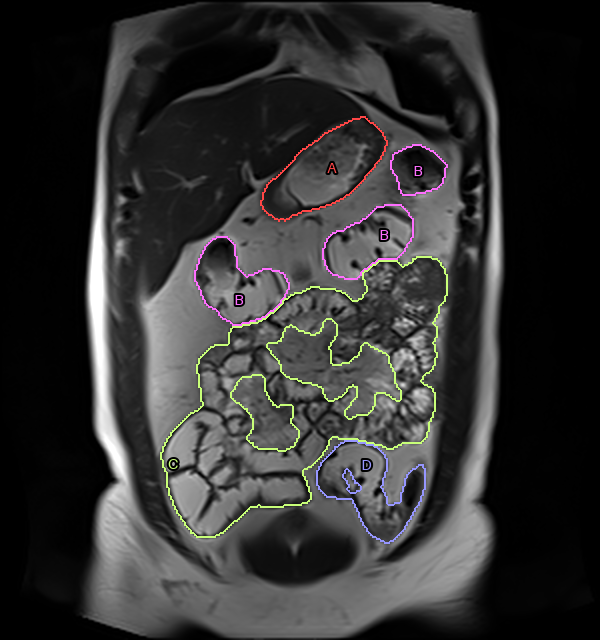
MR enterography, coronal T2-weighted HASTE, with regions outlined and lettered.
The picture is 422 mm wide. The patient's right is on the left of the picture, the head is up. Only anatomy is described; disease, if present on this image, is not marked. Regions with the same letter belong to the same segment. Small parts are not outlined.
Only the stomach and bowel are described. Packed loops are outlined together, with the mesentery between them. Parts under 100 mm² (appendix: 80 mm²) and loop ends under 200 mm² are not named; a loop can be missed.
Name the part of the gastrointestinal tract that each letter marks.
A: stomach
B: transverse colon
C: small intestine
D: sigmoid colon